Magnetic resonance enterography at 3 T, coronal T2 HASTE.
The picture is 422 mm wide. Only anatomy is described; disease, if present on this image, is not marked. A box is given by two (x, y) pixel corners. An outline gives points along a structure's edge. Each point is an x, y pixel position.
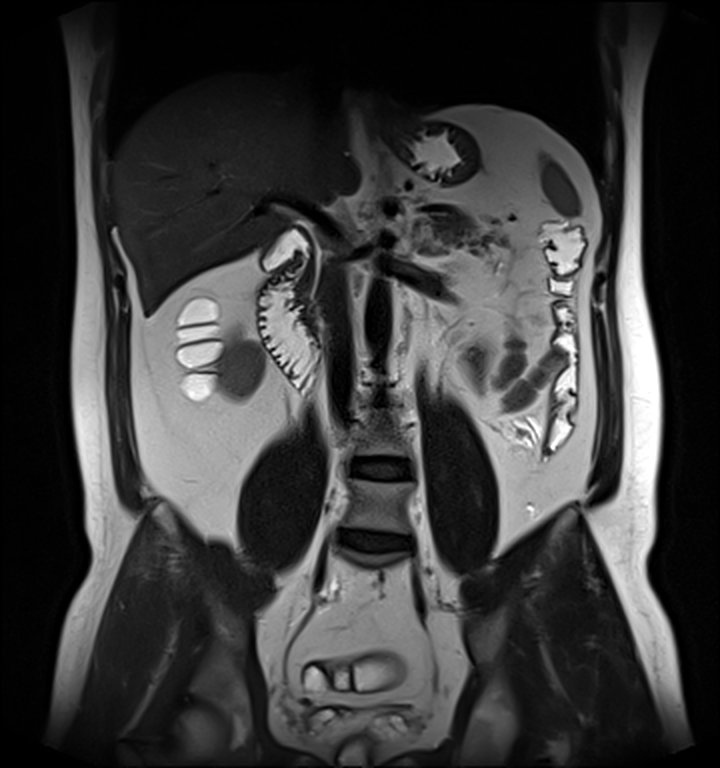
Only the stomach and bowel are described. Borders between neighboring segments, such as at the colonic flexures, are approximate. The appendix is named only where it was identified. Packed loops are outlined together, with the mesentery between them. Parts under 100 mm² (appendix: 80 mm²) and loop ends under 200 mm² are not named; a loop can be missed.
The stomach occupies box (394, 120)-(481, 185).
The duodenum lies at box (256, 224)-(323, 395).
Small intestine: outline (512, 334) (525, 342) (527, 363) (521, 377) (525, 378) (536, 366) (542, 378) (547, 376) (535, 401) (517, 414) (531, 414) (541, 424) (541, 437) (531, 449) (518, 447) (506, 437) (504, 428) (514, 416) (502, 409) (504, 392) (492, 385) (506, 357) (504, 342).
The ascending colon occupies box (174, 294)-(223, 403).
The descending colon is seen at outline (554, 218) (565, 218) (583, 226) (587, 238) (583, 265) (575, 274) (575, 291) (571, 298) (579, 334) (579, 405) (573, 416) (573, 433) (569, 439) (547, 463) (540, 463) (550, 386) (564, 367) (564, 358) (554, 353) (548, 343) (554, 331) (550, 304) (556, 298) (546, 287) (550, 268) (538, 241) (540, 224).
The sigmoid colon occupies box (298, 650)-(405, 701).
The rectum is seen at box (334, 730)-(375, 767).